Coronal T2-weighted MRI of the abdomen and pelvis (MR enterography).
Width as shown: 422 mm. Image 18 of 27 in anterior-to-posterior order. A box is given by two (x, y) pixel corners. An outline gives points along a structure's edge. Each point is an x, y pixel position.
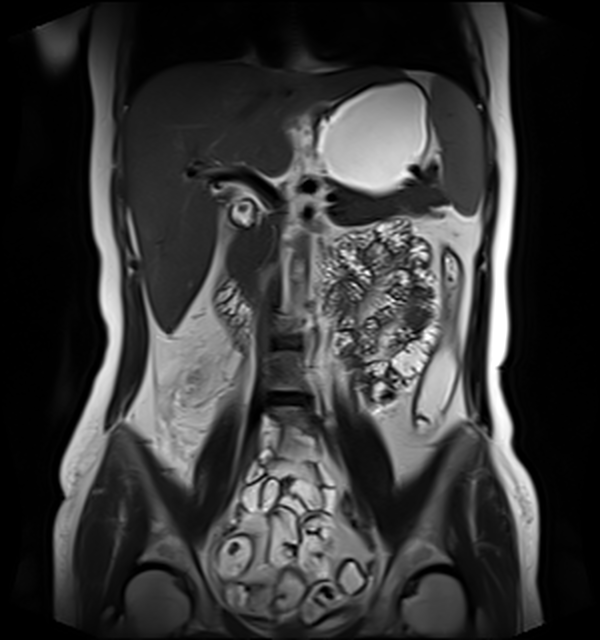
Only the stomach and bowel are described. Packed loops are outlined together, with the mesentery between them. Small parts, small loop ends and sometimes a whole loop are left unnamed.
This slice shows the stomach, the duodenum to the right of the midline, the small intestine on both sides of the midline, the descending colon to the left of the midline and the sigmoid colon to the left of the midline.
The stomach is seen at box (314, 78)-(429, 197).
The duodenum lies in 2 separate regions: box (210, 274)-(253, 355); box (228, 196)-(257, 229).
The small intestine appears in 2 parts: outline (262, 450) (271, 450) (271, 455) (265, 460) (268, 476) (293, 476) (317, 482) (318, 478) (310, 467) (312, 462) (317, 462) (325, 468) (337, 490) (333, 512) (335, 525) (325, 555) (331, 562) (331, 569) (337, 570) (335, 589) (347, 595) (317, 625) (308, 627) (297, 619) (268, 621) (240, 613) (222, 601) (220, 590) (224, 584) (212, 575) (212, 558) (218, 546) (228, 536) (243, 532) (253, 536) (255, 555) (249, 571) (237, 581) (266, 586) (276, 583) (278, 570) (264, 559) (268, 543) (266, 518) (261, 513) (242, 513) (239, 521) (232, 523) (246, 470) (260, 457); outline (394, 216) (405, 216) (413, 231) (431, 246) (429, 269) (435, 276) (435, 287) (441, 300) (441, 331) (415, 383) (407, 391) (400, 391) (391, 407) (372, 415) (360, 409) (350, 389) (350, 370) (332, 349) (336, 318) (324, 311) (324, 304) (328, 288) (336, 282) (324, 262) (330, 255) (334, 240) (342, 234) (365, 230), excluding the area inside outline (370, 290) (375, 290) (373, 296) (375, 311) (360, 323) (358, 321) (360, 304) (366, 299) and outline (400, 308) (403, 310) (403, 313) (401, 314) (403, 316) (401, 325) (398, 327) (394, 323) (393, 327) (395, 329) (387, 336) (389, 357) (387, 359) (372, 359) (371, 361) (366, 361) (368, 356) (373, 356) (378, 351) (380, 332).
The descending colon occupies outline (444, 248) (451, 248) (463, 264) (463, 289) (457, 316) (459, 375) (439, 429) (429, 437) (418, 437) (412, 431) (412, 400) (418, 376) (442, 331).
Sigmoid colon: box (336, 558)-(367, 595).